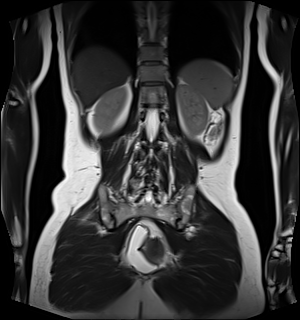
MR enterography, coronal T2-weighted HASTE.
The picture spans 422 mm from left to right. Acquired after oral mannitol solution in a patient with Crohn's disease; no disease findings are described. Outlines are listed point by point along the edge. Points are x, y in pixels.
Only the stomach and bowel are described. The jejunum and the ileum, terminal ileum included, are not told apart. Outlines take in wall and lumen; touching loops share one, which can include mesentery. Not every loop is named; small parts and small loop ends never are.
{"descending colon": "outline (214, 111) (218, 112) (221, 116) (220, 135) (213, 144) (207, 144) (204, 141) (204, 136) (210, 123) (211, 113)", "rectum": "outline (138, 224) (145, 225) (149, 229) (149, 236) (141, 248) (146, 258) (157, 265) (156, 269) (147, 273) (142, 273) (136, 270) (127, 262) (125, 257) (129, 237) (134, 227)"}